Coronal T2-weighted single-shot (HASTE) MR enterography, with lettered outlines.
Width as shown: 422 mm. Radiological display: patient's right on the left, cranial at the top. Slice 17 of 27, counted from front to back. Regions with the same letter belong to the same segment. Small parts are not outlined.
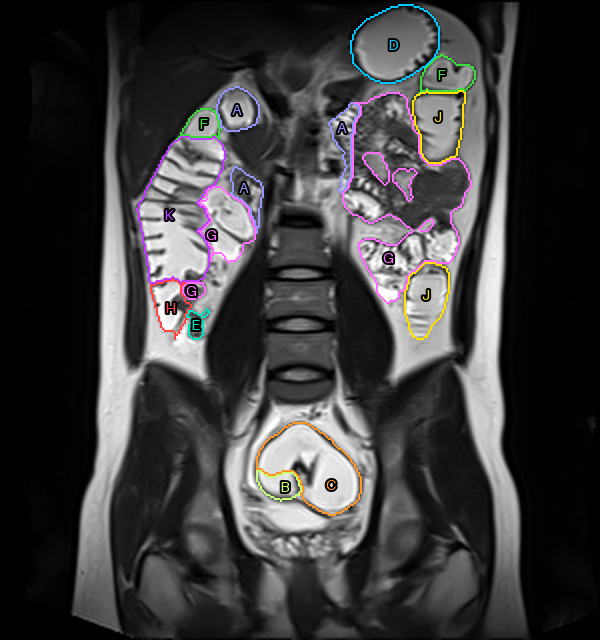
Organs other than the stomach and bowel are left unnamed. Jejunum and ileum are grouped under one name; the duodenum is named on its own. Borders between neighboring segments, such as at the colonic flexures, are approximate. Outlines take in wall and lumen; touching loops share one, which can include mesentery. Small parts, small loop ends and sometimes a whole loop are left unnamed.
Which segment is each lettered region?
A: duodenum
B: rectum
C: sigmoid colon
D: stomach
E: appendix
F: transverse colon
G: small intestine
H: cecum
J: descending colon
K: ascending colon